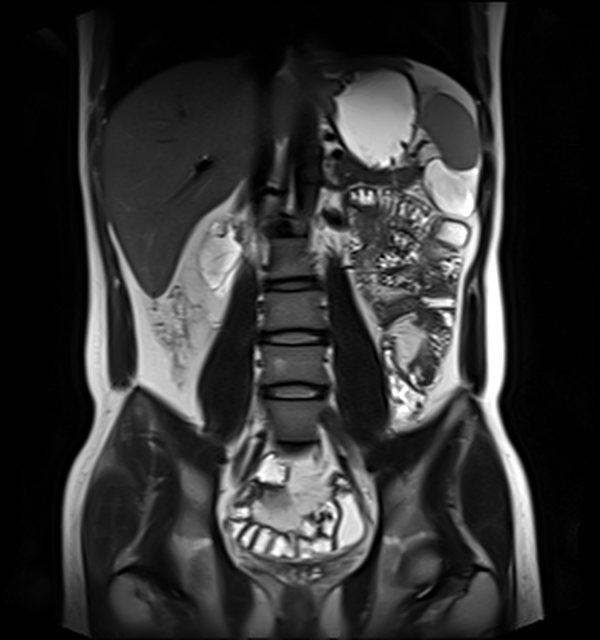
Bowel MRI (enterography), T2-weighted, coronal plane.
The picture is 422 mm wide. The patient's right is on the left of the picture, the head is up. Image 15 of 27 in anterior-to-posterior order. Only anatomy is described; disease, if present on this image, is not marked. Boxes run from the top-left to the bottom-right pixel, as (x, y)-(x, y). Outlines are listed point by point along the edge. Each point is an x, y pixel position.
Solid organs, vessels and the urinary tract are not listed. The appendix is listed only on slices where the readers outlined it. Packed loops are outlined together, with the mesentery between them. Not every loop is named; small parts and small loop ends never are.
The slice passes through the stomach to the left of the midline, the duodenum to the right of the midline, the small intestine on both sides of the midline, the descending colon to the left of the midline, the sigmoid colon and the rectum.
The stomach lies at box (328, 66)-(419, 171).
Duodenum: box (198, 218)-(243, 295).
Small intestine, 3 separate parts: outline (254, 474) (259, 491) (251, 502) (251, 515) (256, 522) (280, 532) (299, 530) (308, 514) (328, 500) (335, 502) (337, 517) (331, 534) (333, 549) (329, 553) (316, 553) (309, 559) (264, 557) (242, 549) (226, 529) (226, 516) (234, 496); box (332, 472)-(349, 487); outline (356, 186) (387, 186) (425, 202) (439, 216) (429, 238) (431, 255) (437, 258) (457, 252) (461, 256) (451, 343) (439, 365) (433, 368) (431, 385) (418, 385) (408, 377) (408, 364) (426, 343) (428, 334) (414, 325) (407, 315) (387, 329) (378, 327) (370, 304) (362, 297) (352, 272) (346, 267) (344, 234) (348, 220) (344, 213) (344, 196).
The descending colon lies in 2 separate regions: outline (384, 334) (393, 336) (395, 359) (403, 375) (407, 372) (405, 377) (425, 392) (425, 403) (415, 413) (408, 413) (402, 402) (388, 393) (390, 376) (382, 363) (380, 347) (380, 338); box (422, 158)-(479, 257).
The sigmoid colon appears in 3 parts: box (256, 452)-(291, 507); box (330, 480)-(365, 551); outline (394, 402) (401, 402) (401, 405) (405, 408) (405, 411) (408, 414) (415, 414) (418, 410) (421, 410) (421, 413) (417, 419) (408, 423) (405, 427) (402, 427) (401, 429) (392, 429) (392, 406) (394, 405).
The rectum occupies box (282, 584)-(311, 619).